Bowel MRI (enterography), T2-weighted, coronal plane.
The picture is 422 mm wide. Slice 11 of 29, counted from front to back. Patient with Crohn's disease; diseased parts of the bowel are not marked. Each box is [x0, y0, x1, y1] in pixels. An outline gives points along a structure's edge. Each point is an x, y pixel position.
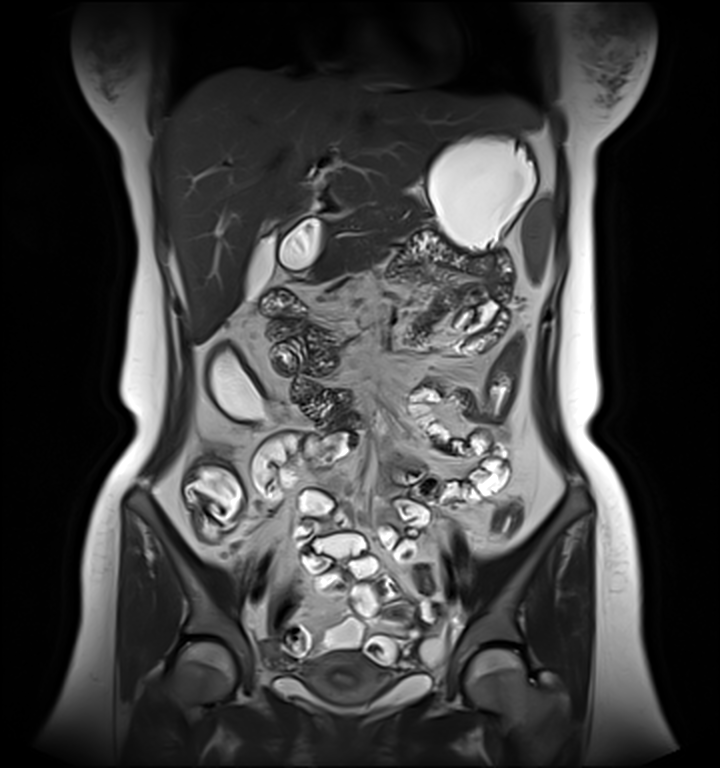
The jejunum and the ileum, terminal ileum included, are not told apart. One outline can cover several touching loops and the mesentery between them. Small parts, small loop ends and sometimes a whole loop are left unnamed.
This slice shows the stomach on the patient's left, the duodenum on both sides of the midline, the small bowel on both sides of the midline, the cecum on the patient's right, the ascending colon on the patient's right, the transverse colon on both sides of the midline and the sigmoid colon on both sides of the midline.
Stomach: box [422, 130, 539, 253].
The duodenum appears in 2 parts: box [276, 216, 325, 273]; outline 414,230 419,230 429,242 425,249 433,257 419,267 408,267 386,279 382,270.
The small bowel lies in 5 separate regions: outline 276,286 291,290 305,304 305,317 339,340 339,367 317,381 324,388 355,392 351,405 359,414 353,422 359,445 325,471 294,465 299,478 297,487 286,491 281,503 270,503 252,487 248,477 248,464 256,446 276,430 316,431 288,397 292,380 278,375 268,357 272,345 264,339 268,318 256,304; outline 306,486 323,488 338,504 349,506 353,527 365,534 371,551 383,560 387,571 412,600 431,596 447,610 453,623 449,628 449,655 443,663 427,671 382,669 361,651 330,651 315,661 300,663 278,649 284,626 303,624 317,640 326,628 354,613 345,599 338,601 320,595 314,589 314,576 298,563 292,526 300,523 296,494; outline 378,406 387,406 409,433 400,435 392,425 387,430 387,437 376,441 372,433 372,414; outline 426,376 441,376 450,390 469,386 477,392 485,416 479,423 468,423 455,399 442,399 439,403 430,403 429,407 452,436 467,436 476,428 489,430 493,443 501,442 507,452 511,477 501,491 485,499 463,507 430,507 431,521 415,538 417,555 411,565 404,565 394,561 392,554 376,539 378,524 384,520 393,522 400,534 406,527 390,498 407,494 408,488 398,487 388,475 388,468 394,464 406,468 425,464 432,474 451,480 467,476 480,461 477,455 440,455 430,445 430,438 422,426 410,419 406,398; outline 422,226 437,230 454,248 468,254 505,248 513,256 515,297 507,304 511,327 479,357 466,357 454,349 460,338 470,335 452,327 457,309 435,326 421,347 402,345 410,324 424,313 436,295 433,279 419,283 398,283 394,279 394,274 419,268 434,257 426,249 430,242 420,231.
The cecum lies at box [190, 514, 235, 543].
The ascending colon occupies box [180, 440, 247, 515].
Transverse colon, 2 separate parts: outline 222,338 229,338 241,348 253,373 265,386 267,397 281,398 291,408 291,415 271,431 256,431 249,425 228,421 208,399 204,391 204,354; box [484, 332, 523, 423].
The sigmoid colon appears in 3 parts: outline 292,580 301,582 301,607 287,618 277,633 268,635 266,620 270,598; box [412, 562, 437, 595]; box [490, 498, 523, 537].